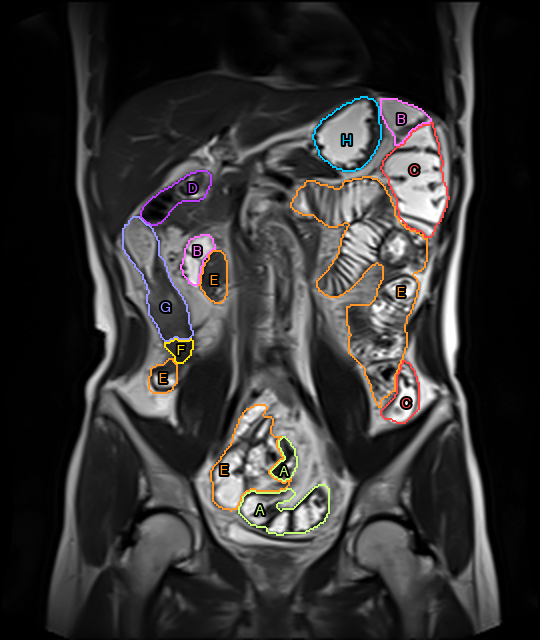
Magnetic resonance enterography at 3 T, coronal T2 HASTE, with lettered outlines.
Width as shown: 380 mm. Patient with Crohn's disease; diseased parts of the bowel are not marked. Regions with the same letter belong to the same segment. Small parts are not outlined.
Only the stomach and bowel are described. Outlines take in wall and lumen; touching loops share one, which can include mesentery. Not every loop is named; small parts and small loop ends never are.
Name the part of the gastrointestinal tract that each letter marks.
A: sigmoid colon
B: transverse colon
C: descending colon
D: duodenum
E: jejunum/ileum
F: cecum
G: ascending colon
H: stomach